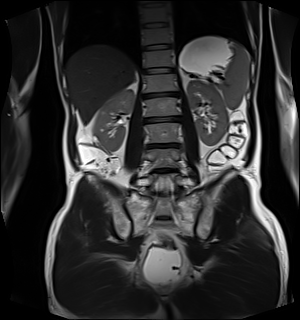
Bowel MRI (enterography), T2-weighted, coronal plane.
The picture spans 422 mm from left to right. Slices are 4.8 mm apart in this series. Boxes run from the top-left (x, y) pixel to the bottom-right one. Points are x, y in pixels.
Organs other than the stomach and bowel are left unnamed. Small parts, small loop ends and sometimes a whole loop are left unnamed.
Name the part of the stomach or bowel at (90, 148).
Ascending colon.
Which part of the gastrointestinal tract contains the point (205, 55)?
Stomach.
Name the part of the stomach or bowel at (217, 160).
Descending colon.
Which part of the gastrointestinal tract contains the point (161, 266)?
Rectum.
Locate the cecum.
Box (82, 157) to (122, 176).
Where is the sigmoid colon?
Box (160, 235) to (175, 247).
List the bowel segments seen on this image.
This slice shows the stomach on the left side, the cecum on the right side, the ascending colon on the right side, the descending colon on the left side, the sigmoid colon and the rectum.